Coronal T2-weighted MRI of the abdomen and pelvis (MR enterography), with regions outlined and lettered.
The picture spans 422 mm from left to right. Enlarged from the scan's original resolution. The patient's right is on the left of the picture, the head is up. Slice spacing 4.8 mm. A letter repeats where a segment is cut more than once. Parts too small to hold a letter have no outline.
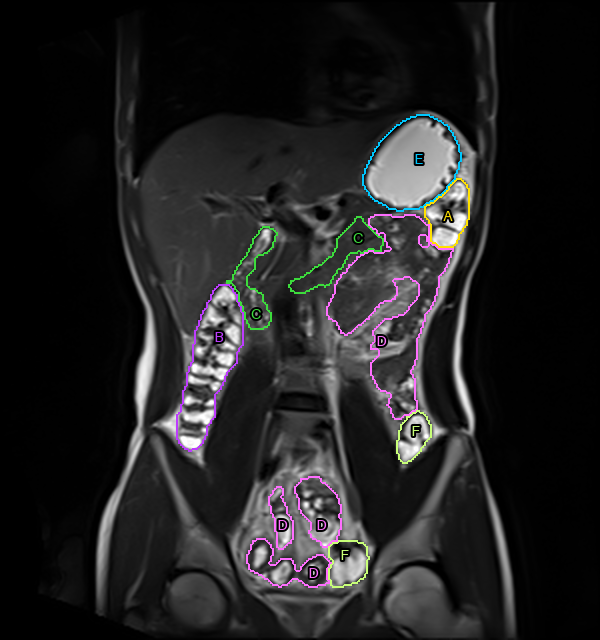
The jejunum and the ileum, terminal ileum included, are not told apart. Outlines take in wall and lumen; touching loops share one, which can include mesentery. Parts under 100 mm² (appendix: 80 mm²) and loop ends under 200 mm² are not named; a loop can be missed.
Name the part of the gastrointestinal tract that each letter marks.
A: transverse colon
B: ascending colon
C: duodenum
D: small intestine (jejunum and ileum)
E: stomach
F: sigmoid colon